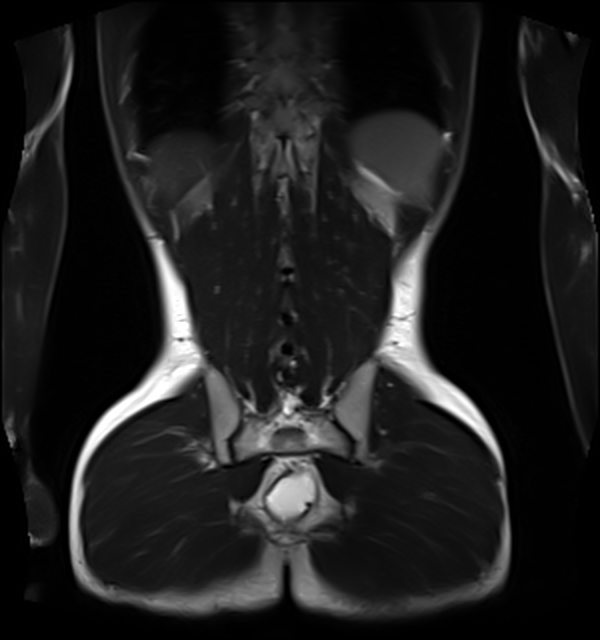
Coronal T2-weighted MRI of the abdomen and pelvis (MR enterography).
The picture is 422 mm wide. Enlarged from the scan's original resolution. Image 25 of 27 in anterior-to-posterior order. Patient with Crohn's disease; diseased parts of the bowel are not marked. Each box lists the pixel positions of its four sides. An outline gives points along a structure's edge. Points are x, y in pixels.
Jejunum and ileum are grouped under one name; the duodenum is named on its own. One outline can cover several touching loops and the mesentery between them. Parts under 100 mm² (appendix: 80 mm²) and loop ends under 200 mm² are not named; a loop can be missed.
The rectum is seen at box left=262, top=468, right=319, bottom=523.